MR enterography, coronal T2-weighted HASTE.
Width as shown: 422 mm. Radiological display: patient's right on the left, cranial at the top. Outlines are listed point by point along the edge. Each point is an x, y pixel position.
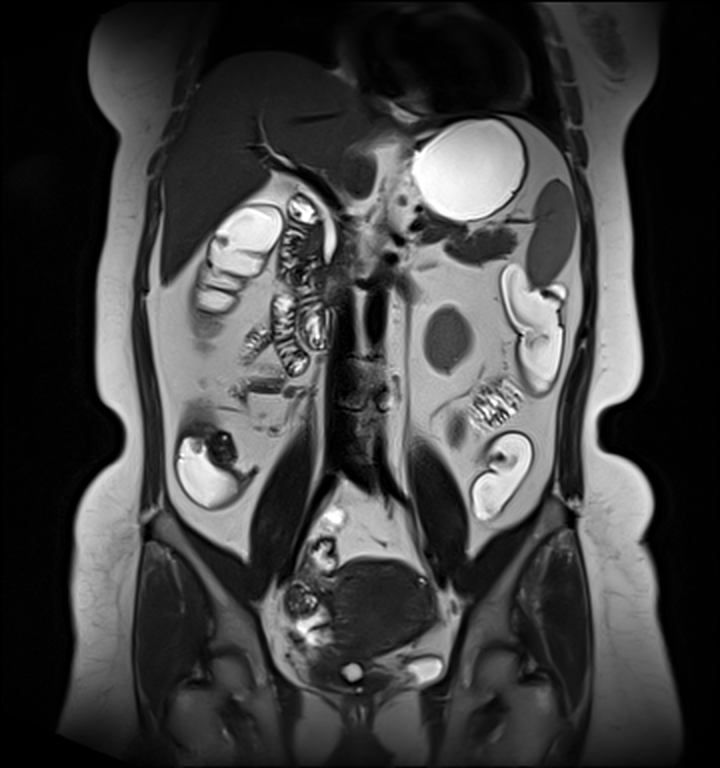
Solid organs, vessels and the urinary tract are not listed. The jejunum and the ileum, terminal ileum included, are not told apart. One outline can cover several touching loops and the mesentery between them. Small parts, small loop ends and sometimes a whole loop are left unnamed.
The slice passes through the stomach on the left side, the duodenum on the right side, the small bowel on both sides, the cecum on the right side, the ascending colon on the right side, the descending colon on the left side, the sigmoid colon on both sides and the rectum.
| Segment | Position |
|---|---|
| stomach | outline 482,116 505,118 523,136 529,154 525,183 507,207 481,221 436,213 414,187 410,173 414,144 460,118 |
| duodenum | outline 294,192 311,198 319,208 317,225 306,227 305,239 294,239 291,244 298,264 305,264 316,254 319,256 313,287 325,307 335,312 331,343 319,351 310,349 298,335 298,300 294,290 278,277 278,246 288,223 288,196 |
| small bowel | outline 206,420 225,428 233,436 237,448 237,461 233,465 214,457 200,435 198,430; outline 266,374 283,376 292,386 305,386 307,393 295,397 284,397 281,393 248,393 245,401 238,401 232,395 234,384; outline 278,292 293,292 297,300 295,333 305,351 313,356 313,363 299,377 286,373 273,347 251,365 240,365 236,359 242,334 252,322 268,319 270,298; outline 304,558 333,572 322,577 313,588 331,610 331,625 335,630 335,643 331,647 308,645 282,609 282,592 294,568; outline 502,374 515,376 527,388 529,401 525,409 497,427 472,427 463,449 452,451 446,441 446,422 450,414 454,410 465,412 468,400 480,384 |
| cecum | outline 192,432 205,440 214,458 239,472 247,484 233,503 221,509 196,505 182,493 176,481 172,469 176,438 |
| ascending colon | outline 198,400 211,406 215,421 206,419 197,431 176,435 184,408; outline 250,202 279,206 285,229 269,252 261,275 249,276 249,283 237,292 239,303 221,316 223,327 207,338 215,347 200,349 194,345 198,338 192,333 190,310 186,307 196,270 206,257 206,246 218,224 |
| descending colon | outline 506,430 527,434 535,446 533,467 521,485 500,477 478,457 478,450 490,438; outline 506,264 521,264 529,285 540,290 548,284 567,286 561,314 565,324 561,369 555,387 539,397 530,395 518,373 516,336 500,305 500,270 |
| sigmoid colon | outline 320,536 333,536 337,540 337,567 333,571 316,565 304,553 306,546; outline 484,470 495,472 519,489 501,515 487,521 476,521 470,509 470,486 |
| rectum | outline 346,696 373,698 373,717 365,725 354,725 350,721 344,705 |